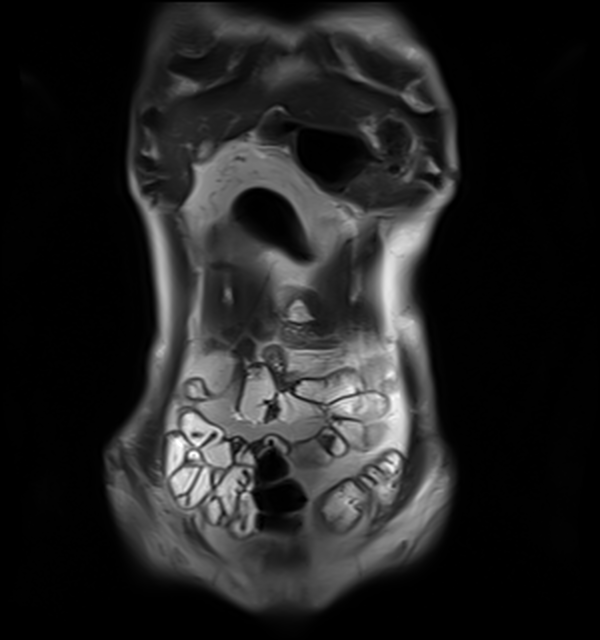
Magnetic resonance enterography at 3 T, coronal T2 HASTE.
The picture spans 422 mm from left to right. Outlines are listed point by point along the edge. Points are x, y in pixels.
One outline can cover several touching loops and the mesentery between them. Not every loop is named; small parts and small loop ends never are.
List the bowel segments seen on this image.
This slice shows the stomach, the small intestine on both sides of the midline, the transverse colon, the descending colon on the patient's left and the sigmoid colon.
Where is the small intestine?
Outline (228, 328) (251, 338) (258, 352) (268, 344) (279, 344) (285, 350) (287, 367) (300, 376) (323, 376) (349, 366) (363, 376) (370, 388) (389, 398) (389, 409) (381, 418) (385, 426) (383, 439) (371, 449) (350, 449) (343, 457) (336, 457) (321, 467) (298, 467) (286, 461) (275, 447) (266, 449) (255, 462) (255, 485) (251, 492) (257, 510) (253, 520) (255, 529) (245, 537) (234, 537) (225, 527) (210, 525) (197, 507) (178, 507) (168, 489) (168, 480) (160, 469) (162, 440) (168, 430) (176, 427) (180, 406) (197, 408) (210, 422) (221, 426) (228, 436) (241, 436) (248, 442) (266, 434) (279, 434) (288, 442) (305, 440) (324, 425) (324, 418) (298, 419) (293, 423) (274, 419) (259, 425) (238, 421) (234, 417) (234, 406) (240, 382) (232, 379) (236, 358) (222, 335); outline (194, 376) (203, 378) (212, 390) (219, 392) (219, 395) (205, 401) (186, 399) (184, 397) (184, 382); outline (302, 292) (315, 294) (323, 311) (333, 322) (333, 335) (339, 338) (335, 347) (292, 349) (286, 347) (277, 335) (263, 341) (254, 335) (258, 326) (265, 324) (294, 296).
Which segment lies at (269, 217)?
Transverse colon.
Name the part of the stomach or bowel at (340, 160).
Stomach.
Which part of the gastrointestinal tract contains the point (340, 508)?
Sigmoid colon.
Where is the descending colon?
Outline (390, 448) (397, 448) (405, 456) (399, 493) (391, 507) (378, 507) (370, 490) (356, 476) (366, 464).